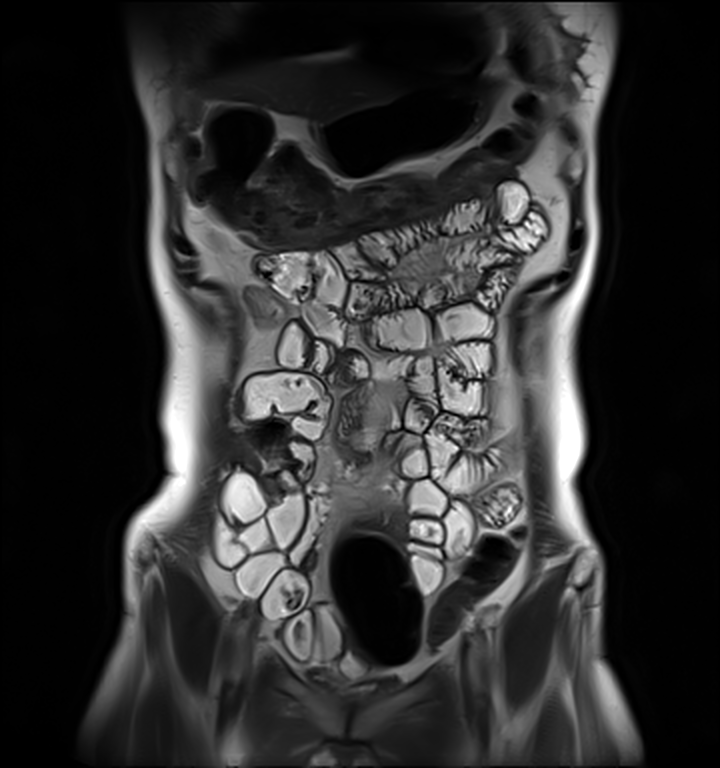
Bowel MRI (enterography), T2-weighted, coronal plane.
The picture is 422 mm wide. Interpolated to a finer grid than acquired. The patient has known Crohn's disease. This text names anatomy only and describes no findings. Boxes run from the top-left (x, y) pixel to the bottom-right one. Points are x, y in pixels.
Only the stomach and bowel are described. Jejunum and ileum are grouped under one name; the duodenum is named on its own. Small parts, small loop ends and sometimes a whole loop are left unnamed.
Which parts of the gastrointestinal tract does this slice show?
This slice shows the stomach, the jejunum/ileum on both sides, the transverse colon on both sides and the sigmoid colon.
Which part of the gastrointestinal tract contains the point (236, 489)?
Jejunum/ileum.
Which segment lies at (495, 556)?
Sigmoid colon.
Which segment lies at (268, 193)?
Transverse colon.
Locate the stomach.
Box (318, 86) to (495, 179).